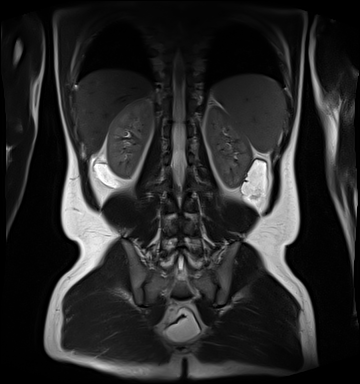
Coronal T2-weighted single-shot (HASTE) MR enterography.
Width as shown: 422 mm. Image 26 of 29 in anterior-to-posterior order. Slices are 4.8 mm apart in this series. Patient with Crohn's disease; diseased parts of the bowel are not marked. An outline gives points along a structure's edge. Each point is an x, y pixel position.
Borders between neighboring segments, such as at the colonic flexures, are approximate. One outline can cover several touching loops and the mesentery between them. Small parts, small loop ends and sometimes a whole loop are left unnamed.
The ascending colon is seen at outline 101,154 104,154 109,168 118,181 118,186 114,189 104,185 93,171 93,162.
The descending colon lies at outline 256,157 263,158 267,162 268,184 264,196 254,205 243,200 239,188.
Rectum: outline 181,307 188,307 193,311 201,327 201,332 191,340 175,343 167,339 162,331 177,317 177,311.